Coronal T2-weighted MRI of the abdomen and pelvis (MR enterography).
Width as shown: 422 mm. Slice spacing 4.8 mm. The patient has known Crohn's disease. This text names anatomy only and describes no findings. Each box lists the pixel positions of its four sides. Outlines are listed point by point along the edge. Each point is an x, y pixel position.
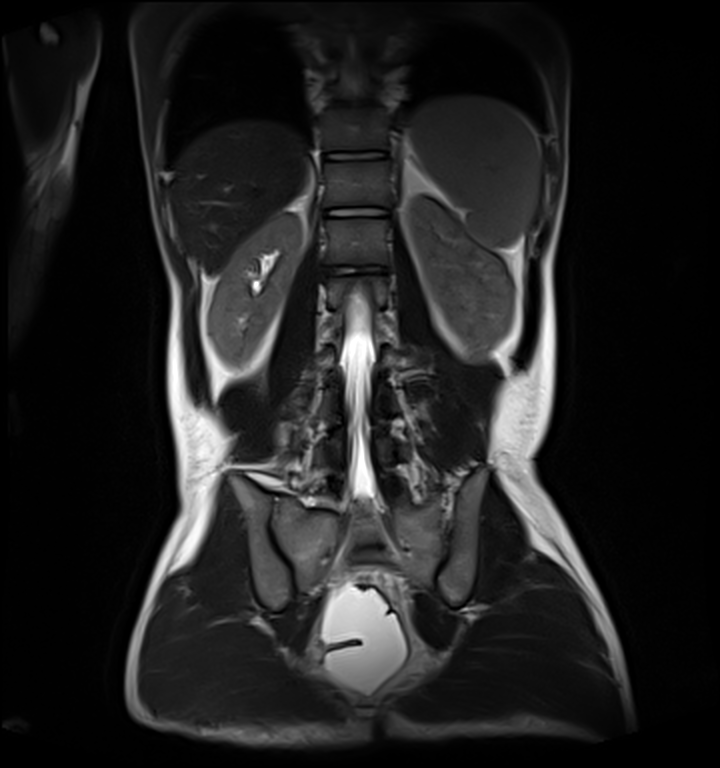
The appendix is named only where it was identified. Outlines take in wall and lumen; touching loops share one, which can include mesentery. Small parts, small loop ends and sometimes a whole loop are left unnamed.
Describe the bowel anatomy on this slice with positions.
The slice passes through the rectum.
The rectum occupies box left=318, top=578, right=411, bottom=697.